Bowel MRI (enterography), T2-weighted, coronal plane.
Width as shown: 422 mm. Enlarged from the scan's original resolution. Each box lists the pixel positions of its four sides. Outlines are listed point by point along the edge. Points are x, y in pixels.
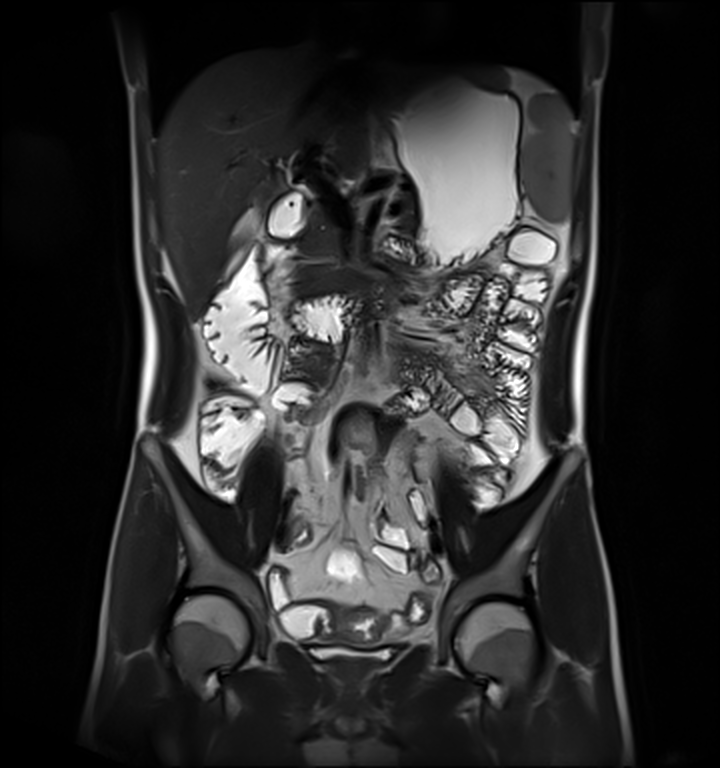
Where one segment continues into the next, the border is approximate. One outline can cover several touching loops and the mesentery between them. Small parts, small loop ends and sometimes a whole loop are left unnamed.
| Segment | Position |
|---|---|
| stomach | box left=262, top=240, right=297, bottom=283; box left=390, top=74, right=523, bottom=269 |
| duodenum | box left=264, top=188, right=311, bottom=241; outline (380, 284) (389, 290) (387, 309) (372, 315) (343, 349) (296, 335) (282, 317) (284, 308) (294, 300) (324, 292) (369, 294); box left=376, top=232, right=419, bottom=265 |
| small bowel | outline (272, 566) (281, 566) (287, 572) (290, 600) (317, 598) (331, 600) (348, 610) (367, 606) (380, 614) (389, 614) (406, 611) (410, 592) (423, 592) (429, 598) (433, 617) (392, 625) (389, 633) (373, 645) (358, 645) (337, 633) (326, 635) (321, 631) (311, 639) (294, 643) (272, 617) (268, 605) (268, 570); outline (294, 334) (343, 354) (331, 387) (301, 421) (286, 419) (270, 403) (270, 396) (280, 383) (284, 346); box left=286, top=524, right=311, bottom=547; box left=324, top=546, right=363, bottom=579; outline (380, 508) (385, 508) (387, 517) (396, 526) (407, 530) (416, 548) (431, 554) (439, 562) (443, 577) (435, 585) (426, 585) (415, 571) (403, 575) (394, 573) (372, 553) (376, 539) (374, 518); outline (502, 262) (509, 262) (514, 268) (545, 266) (551, 274) (551, 289) (541, 322) (539, 353) (525, 368) (531, 394) (527, 437) (507, 467) (492, 467) (474, 479) (462, 463) (466, 440) (443, 417) (430, 409) (423, 415) (398, 421) (384, 413) (384, 404) (400, 391) (392, 346) (435, 342) (442, 352) (452, 356) (468, 351) (464, 328) (470, 319) (470, 304) (461, 310) (459, 321) (454, 321) (428, 315) (424, 309) (426, 300) (452, 272) (479, 266) (497, 274) |
| cecum | outline (210, 458) (222, 468) (231, 468) (243, 458) (235, 482) (235, 497) (231, 501) (210, 491) (198, 473) (198, 462) |
| ascending colon | box left=196, top=376, right=265, bottom=467 |
| transverse colon | outline (256, 240) (265, 246) (261, 273) (271, 298) (269, 331) (283, 344) (279, 383) (271, 395) (259, 401) (238, 389) (226, 370) (210, 357) (200, 331) (200, 320) (212, 296); box left=504, top=224, right=559, bottom=267 |
| sigmoid colon | outline (350, 402) (373, 402) (380, 414) (397, 418) (398, 422) (409, 422) (393, 439) (389, 438) (387, 457) (381, 462) (387, 468) (383, 477) (370, 477) (366, 473) (374, 445) (374, 430) (363, 419) (349, 422) (345, 430) (345, 449) (337, 463) (330, 463) (328, 440) (332, 418); box left=408, top=484, right=427, bottom=525; box left=472, top=466, right=513, bottom=511 |